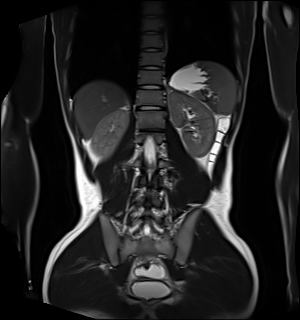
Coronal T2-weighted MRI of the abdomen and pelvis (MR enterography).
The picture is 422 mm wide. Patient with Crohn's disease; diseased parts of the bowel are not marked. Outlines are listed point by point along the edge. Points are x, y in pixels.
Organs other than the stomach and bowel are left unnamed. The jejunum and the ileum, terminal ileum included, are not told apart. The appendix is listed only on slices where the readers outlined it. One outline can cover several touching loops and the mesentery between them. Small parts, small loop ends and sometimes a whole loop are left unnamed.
Seen on this image: the stomach on the patient's left, the descending colon on the patient's left and the rectum.
Stomach: outline 190,63 196,63 208,72 209,79 207,86 191,94 171,88 168,85 170,76 180,67.
The descending colon occupies outline 220,115 230,115 230,126 221,142 221,145 213,164 209,167 207,166 208,155 216,132 217,116.
The rectum is seen at outline 144,262 149,262 151,264 157,263 164,268 165,275 162,279 171,289 171,293 168,297 164,299 144,300 136,297 131,292 130,285 134,280 138,278 132,273 132,270 136,265 140,266.